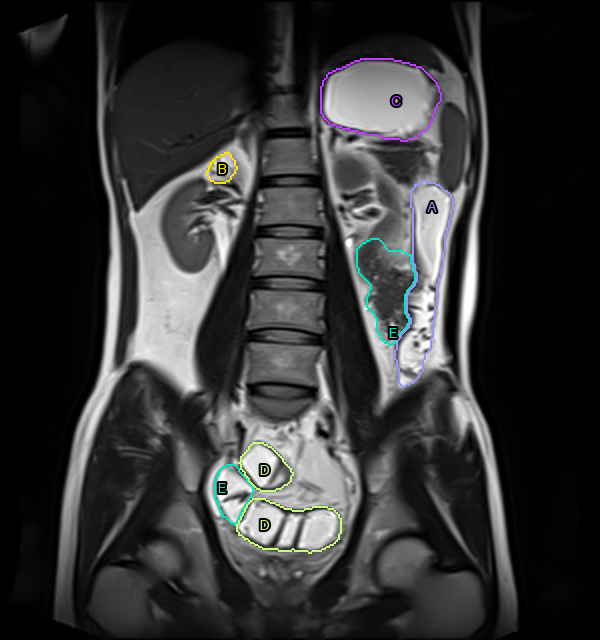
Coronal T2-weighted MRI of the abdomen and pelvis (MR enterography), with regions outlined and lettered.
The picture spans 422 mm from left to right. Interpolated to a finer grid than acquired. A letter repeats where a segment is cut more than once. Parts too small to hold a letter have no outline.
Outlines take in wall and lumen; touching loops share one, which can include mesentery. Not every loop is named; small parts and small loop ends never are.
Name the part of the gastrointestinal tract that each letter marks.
A: descending colon
B: duodenum
C: stomach
D: sigmoid colon
E: small bowel